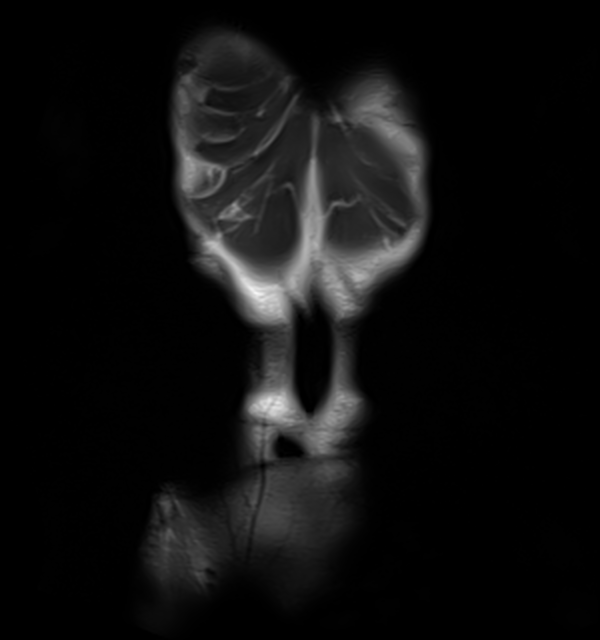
MR enterography, coronal T2-weighted HASTE.
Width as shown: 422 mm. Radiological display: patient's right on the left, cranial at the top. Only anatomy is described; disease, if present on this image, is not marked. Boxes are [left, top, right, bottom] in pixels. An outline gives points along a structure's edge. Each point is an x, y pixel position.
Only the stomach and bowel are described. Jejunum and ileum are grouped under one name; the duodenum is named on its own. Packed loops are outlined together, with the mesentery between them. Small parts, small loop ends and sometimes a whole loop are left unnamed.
No stomach, small bowel, colon or rectum is identified on this slice.